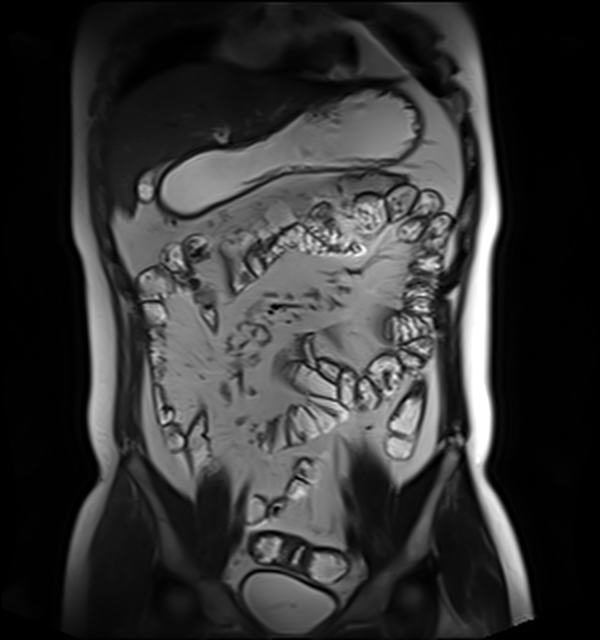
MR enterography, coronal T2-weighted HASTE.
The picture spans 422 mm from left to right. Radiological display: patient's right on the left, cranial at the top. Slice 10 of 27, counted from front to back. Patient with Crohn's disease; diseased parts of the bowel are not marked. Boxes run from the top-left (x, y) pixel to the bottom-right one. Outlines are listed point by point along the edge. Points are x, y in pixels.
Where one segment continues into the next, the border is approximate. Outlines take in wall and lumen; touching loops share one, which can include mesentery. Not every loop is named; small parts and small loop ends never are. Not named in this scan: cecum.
Seen on this image: the stomach on both sides of the midline, the small intestine (jejunum and ileum) on both sides of the midline, the ascending colon on the patient's right, the transverse colon on both sides of the midline, the descending colon on the patient's left and the sigmoid colon.
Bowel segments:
- Stomach: outline 366,84 385,84 405,92 421,112 421,139 399,163 379,169 282,175 195,219 178,219 158,207 156,186 160,174 172,162 208,146 247,144 257,140 298,112 339,98
- Small intestine (jejunum and ileum): outline 192,234 205,236 211,242 209,251 213,257 207,263 198,263 195,275 202,286 213,292 219,318 217,331 212,333 200,317 200,306 194,301 191,291 176,287 171,295 159,296 167,306 167,323 159,330 165,336 165,351 161,356 163,397 165,405 172,412 175,410 173,415 179,427 184,432 187,430 186,463 166,447 156,427 156,408 150,393 148,332 140,317 140,304 136,301 136,274 155,264 168,242 179,244; outline 302,456 313,458 319,464 317,479 311,484 309,493 299,501 288,501 275,517 248,525 244,521 246,496 259,494 268,502 283,496 288,480 294,475 292,468; outline 398,174 407,176 420,190 437,190 443,196 443,211 453,220 443,254 431,357 415,379 404,379 399,389 391,397 386,397 379,407 352,411 349,419 331,433 324,433 301,445 269,453 262,451 258,436 268,422 283,414 288,406 306,403 306,396 274,371 276,354 291,350 300,334 313,332 313,347 318,356 347,364 358,374 363,374 368,362 390,347 376,337 376,324 388,310 399,310 404,305 402,294 408,279 408,264 414,257 414,244 398,239 397,223 386,225 375,237 362,237 336,219 335,223 344,236 367,246 365,255 308,255 297,249 288,249 263,275 256,277 248,265 248,252 265,252 274,234 303,222 312,208 322,202 329,202 334,210 349,216 356,196 364,192 387,192
- Ascending colon: box (218, 230) to (255, 295)
- Transverse colon: outline 288,194 303,194 308,200 319,194 323,201 312,207 299,223 292,223 274,233 265,251 248,251 248,236 242,230 257,228 256,220 260,217 262,208 274,198 285,198; outline 358,170 387,170 397,175 383,193 364,191 352,199 332,189 332,180 336,176
- Descending colon: outline 420,374 427,378 427,411 421,429 417,433 388,431 384,424 390,412
- Sigmoid colon: box (246, 530) to (351, 585); box (384, 430) to (421, 461)